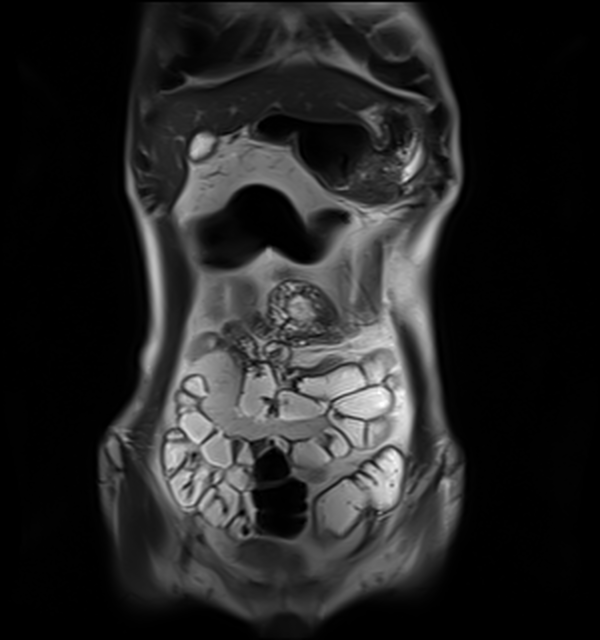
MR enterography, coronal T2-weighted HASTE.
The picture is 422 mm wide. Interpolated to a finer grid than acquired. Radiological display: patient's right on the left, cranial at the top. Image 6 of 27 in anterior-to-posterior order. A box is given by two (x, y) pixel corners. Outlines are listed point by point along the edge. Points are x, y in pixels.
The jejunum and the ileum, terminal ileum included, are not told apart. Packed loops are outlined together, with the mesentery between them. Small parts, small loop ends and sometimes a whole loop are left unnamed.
Seen on this image: the stomach, the jejunum/ileum on both sides of the midline, the transverse colon on both sides of the midline, the descending colon to the left of the midline and the sigmoid colon.
The stomach occupies box (250, 100)-(427, 205).
The jejunum/ileum occupies outline (280, 270) (287, 270) (298, 280) (317, 286) (333, 302) (340, 316) (349, 312) (360, 296) (369, 298) (377, 306) (377, 321) (362, 327) (355, 337) (348, 337) (335, 345) (294, 347) (292, 366) (311, 368) (328, 354) (344, 362) (359, 362) (368, 352) (387, 348) (395, 358) (395, 371) (399, 374) (401, 387) (389, 414) (391, 433) (387, 439) (377, 447) (354, 449) (347, 457) (334, 459) (327, 464) (325, 477) (317, 483) (310, 481) (303, 469) (290, 469) (290, 462) (281, 449) (266, 449) (253, 464) (255, 487) (251, 490) (251, 503) (255, 508) (255, 531) (245, 539) (232, 539) (223, 529) (212, 527) (201, 515) (184, 511) (174, 501) (160, 467) (160, 444) (164, 432) (176, 425) (174, 394) (188, 374) (201, 374) (207, 380) (209, 393) (199, 405) (228, 436) (257, 440) (279, 434) (297, 440) (317, 436) (326, 427) (325, 417) (307, 421) (256, 421) (240, 415) (236, 398) (242, 374) (230, 354) (216, 349) (199, 359) (188, 357) (190, 344) (196, 336) (202, 332) (219, 332) (226, 322) (240, 319) (234, 293) (236, 282) (245, 280) (253, 284) (257, 294) (253, 307) (258, 312) (265, 312) (268, 292) (278, 283) (276, 274).
Transverse colon: box (190, 182)-(351, 271).
The descending colon lies at box (348, 444)-(409, 511).
Sigmoid colon, 2 separate parts: box (252, 448)-(307, 539); box (312, 476)-(371, 547).